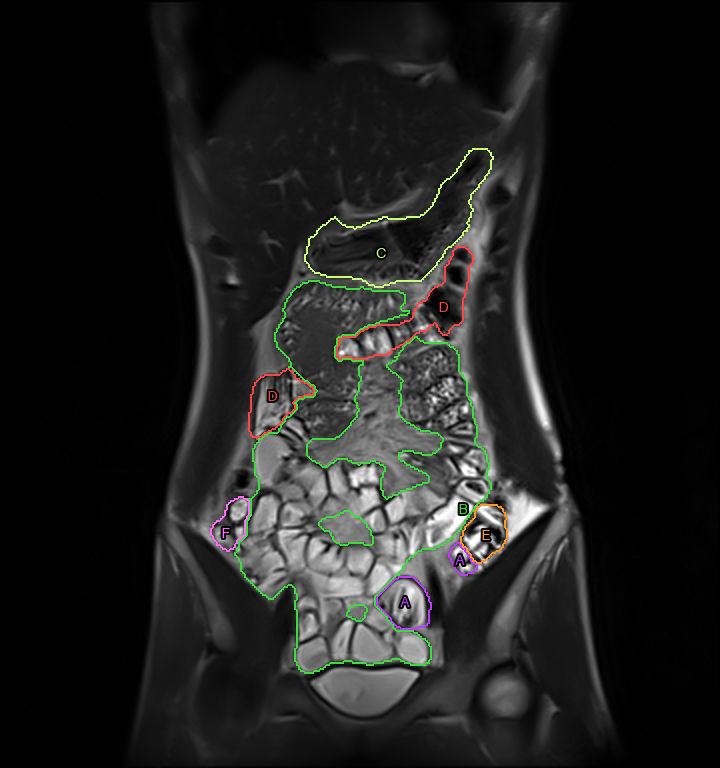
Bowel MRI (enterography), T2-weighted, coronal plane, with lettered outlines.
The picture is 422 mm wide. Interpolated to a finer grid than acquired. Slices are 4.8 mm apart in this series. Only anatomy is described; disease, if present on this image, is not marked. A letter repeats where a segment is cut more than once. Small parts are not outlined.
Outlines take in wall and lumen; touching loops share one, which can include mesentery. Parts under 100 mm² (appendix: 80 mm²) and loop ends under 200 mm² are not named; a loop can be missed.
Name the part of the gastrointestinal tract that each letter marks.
A: sigmoid colon
B: small intestine
C: stomach
D: transverse colon
E: descending colon
F: cecum